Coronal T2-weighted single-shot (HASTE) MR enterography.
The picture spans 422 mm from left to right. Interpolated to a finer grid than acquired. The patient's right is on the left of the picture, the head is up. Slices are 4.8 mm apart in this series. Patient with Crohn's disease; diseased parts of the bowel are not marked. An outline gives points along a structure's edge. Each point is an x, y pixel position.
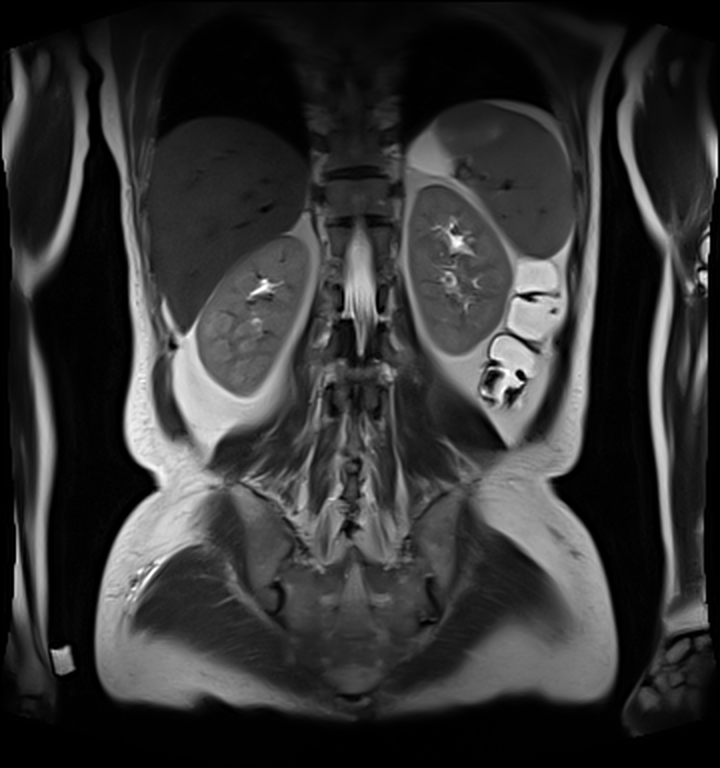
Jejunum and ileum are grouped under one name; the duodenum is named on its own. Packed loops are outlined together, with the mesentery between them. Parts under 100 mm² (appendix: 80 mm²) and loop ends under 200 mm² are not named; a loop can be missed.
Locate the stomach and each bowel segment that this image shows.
Seen on this image: the stomach to the left of the midline and the descending colon to the left of the midline.
The stomach lies at outline (436, 120) (445, 143) (459, 158) (453, 181) (422, 175) (410, 169) (404, 159) (410, 140).
The descending colon occupies outline (524, 258) (551, 260) (561, 272) (563, 297) (541, 348) (537, 369) (519, 403) (513, 407) (490, 407) (478, 395) (478, 380) (486, 365) (488, 342) (504, 327) (514, 270).